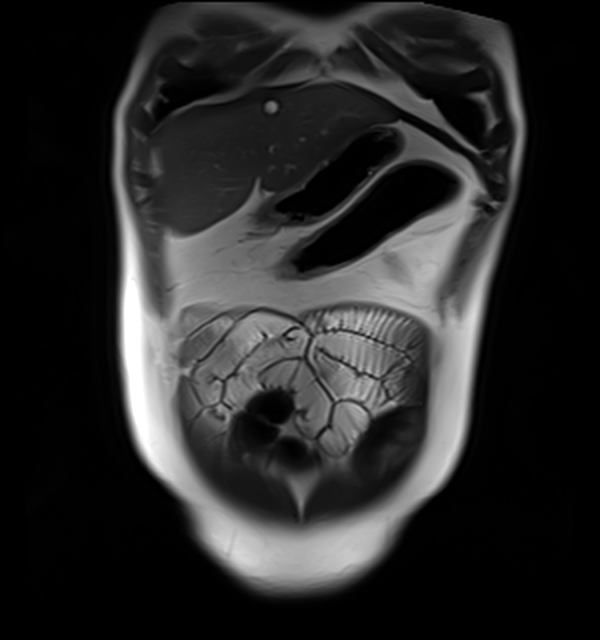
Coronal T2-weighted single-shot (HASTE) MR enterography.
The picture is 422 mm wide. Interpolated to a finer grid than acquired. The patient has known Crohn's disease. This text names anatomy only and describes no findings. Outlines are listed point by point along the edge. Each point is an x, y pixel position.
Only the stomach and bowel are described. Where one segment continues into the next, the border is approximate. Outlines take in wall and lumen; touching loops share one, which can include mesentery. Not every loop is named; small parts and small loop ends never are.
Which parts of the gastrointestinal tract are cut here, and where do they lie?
This slice shows the stomach on both sides of the midline, the small intestine on both sides of the midline, the transverse colon and the sigmoid colon on both sides of the midline.
Stomach: outline 378,126 399,130 403,136 403,149 335,213 317,223 297,227 276,227 252,219 252,214 264,202 291,190 338,144.
The small intestine lies at outline 342,302 385,306 413,316 425,326 427,345 423,363 411,382 407,397 380,409 375,415 370,413 369,419 357,432 349,453 341,457 324,457 305,439 286,433 286,426 296,409 294,392 287,387 262,389 235,404 225,428 229,451 225,445 208,449 190,421 188,404 178,387 184,374 191,376 194,371 193,363 180,363 180,342 192,333 192,328 230,310 241,316 256,308 269,308 301,320 308,310.
The transverse colon is seen at outline 416,158 433,160 455,170 463,182 457,199 416,221 347,267 311,279 282,279 278,275 278,264 294,244 341,214 390,168.
Sigmoid colon, 2 separate parts: outline 270,390 293,392 295,409 285,426 285,433 305,440 309,449 319,456 317,467 306,467 299,479 290,477 283,469 267,461 257,457 236,457 230,451 230,416 236,404 256,392; outline 388,406 403,408 403,427 393,441 379,452 373,467 361,471 352,469 350,458 358,432 372,416.